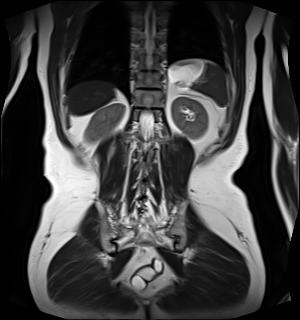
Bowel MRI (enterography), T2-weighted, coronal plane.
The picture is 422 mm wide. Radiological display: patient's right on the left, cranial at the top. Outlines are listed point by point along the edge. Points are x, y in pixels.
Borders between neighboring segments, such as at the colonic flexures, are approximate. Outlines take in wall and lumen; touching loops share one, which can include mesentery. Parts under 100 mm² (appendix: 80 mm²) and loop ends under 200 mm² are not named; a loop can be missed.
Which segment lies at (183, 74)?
Stomach.
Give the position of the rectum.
Outline (150, 263) (157, 270) (161, 270) (163, 268) (163, 272) (150, 281) (143, 290) (136, 290) (130, 283) (131, 276) (139, 267).
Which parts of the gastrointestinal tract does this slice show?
This slice shows the stomach to the left of the midline, the sigmoid colon and the rectum.